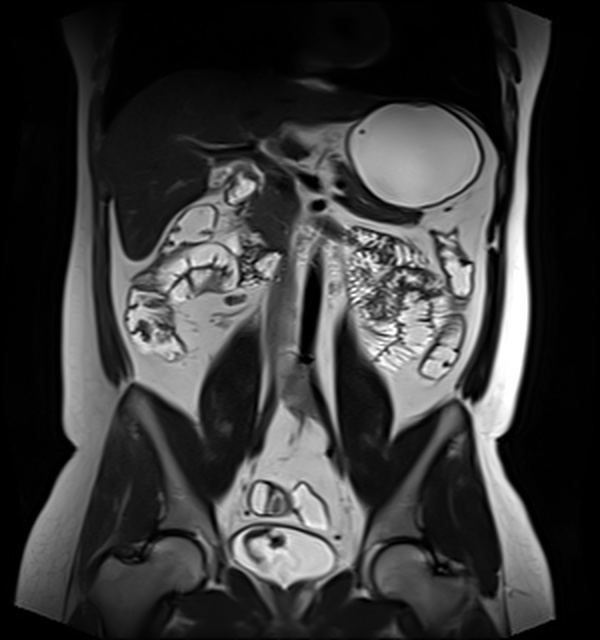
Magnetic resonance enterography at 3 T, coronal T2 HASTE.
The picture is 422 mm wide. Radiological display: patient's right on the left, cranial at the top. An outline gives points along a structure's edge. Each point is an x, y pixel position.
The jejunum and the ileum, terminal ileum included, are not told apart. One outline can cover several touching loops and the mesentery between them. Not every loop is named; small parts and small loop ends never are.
Seen on this image: the stomach to the left of the midline, the duodenum, the small intestine on both sides of the midline, the cecum to the right of the midline, the ascending colon to the right of the midline, the transverse colon to the right of the midline, the descending colon to the left of the midline and the sigmoid colon.
{"stomach": "outline 396,100 441,104 459,114 475,130 485,157 479,177 465,191 433,207 404,209 380,201 366,189 346,151 348,132 370,110", "duodenum": "outline 236,166 249,168 259,176 259,189 249,198 251,205 247,208 245,221 241,225 257,232 268,248 279,248 287,252 283,285 256,279 256,274 246,259 246,248 240,241 238,226 230,221 230,212 234,208 224,201 224,190 228,187 232,170; outline 306,224 315,232 315,241 309,246 307,261 300,263 296,259 294,234 300,226", "small intestine": "outline 234,230 237,241 245,248 245,259 255,274 255,285 225,293 202,293 181,303 154,289 158,266 176,250 217,242 226,232; outline 354,226 383,232 413,244 427,258 425,267 443,282 449,310 447,321 435,330 425,349 395,373 374,365 364,345 368,332 348,303 346,246, minus the area inside outline 384,268 389,268 389,271 386,271 381,277 376,277 376,274", "cecum": "outline 154,322 171,330 185,344 187,351 177,361 170,363 155,353 142,353 130,341 126,330 133,332 144,324", "ascending colon": "outline 170,230 209,232 209,237 201,243 176,249 157,266 153,289 169,298 175,333 155,321 128,331 124,323 124,312 130,280 134,274 154,261 164,236", "transverse colon": "outline 194,202 209,202 217,208 215,229 211,239 205,243 202,242 210,237 207,229 168,231 178,214", "descending colon": "outline 454,312 463,314 467,324 461,355 447,375 437,381 426,379 420,375 420,364 426,350; outline 432,228 455,228 461,249 475,264 475,285 463,305 456,305 446,289 446,278 438,265 434,240 430,235", "sigmoid colon": "outline 256,480 269,480 286,490 291,490 298,482 307,482 327,504 331,520 329,527 325,531 314,533 304,527 293,513 283,517 254,515 246,505 246,494"}